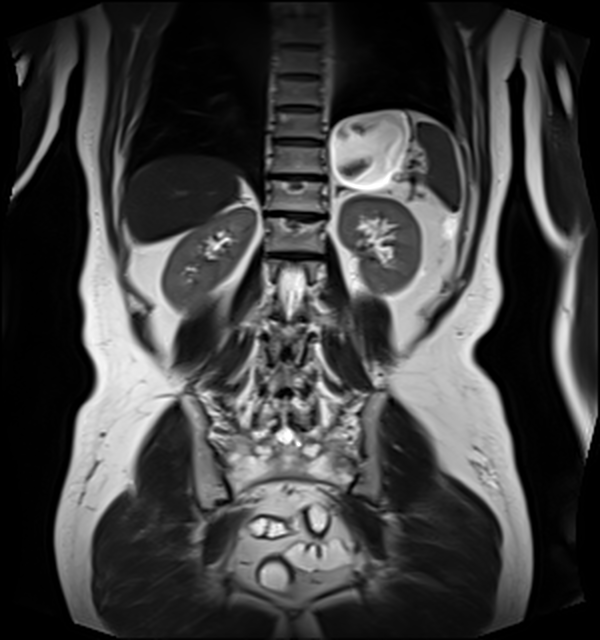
Bowel MRI (enterography), T2-weighted, coronal plane.
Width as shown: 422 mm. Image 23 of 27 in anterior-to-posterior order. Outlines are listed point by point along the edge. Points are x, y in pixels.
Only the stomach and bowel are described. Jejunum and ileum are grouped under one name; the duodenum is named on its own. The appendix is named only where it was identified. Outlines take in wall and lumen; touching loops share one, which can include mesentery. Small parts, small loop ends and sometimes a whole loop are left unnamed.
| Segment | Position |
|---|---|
| stomach | outline (382, 108) (399, 108) (411, 122) (411, 151) (403, 173) (391, 187) (381, 191) (358, 191) (340, 185) (332, 175) (328, 153) (328, 136) (334, 124) (352, 114) |
| sigmoid colon | outline (314, 502) (323, 504) (331, 516) (331, 529) (323, 539) (310, 539) (299, 527) (295, 533) (279, 539) (256, 539) (248, 531) (248, 522) (258, 514) (295, 518) (300, 508); outline (336, 540) (345, 544) (351, 558) (349, 563) (341, 567) (323, 571) (302, 571) (284, 559) (284, 552) (294, 542) (323, 544) |
| rectum | outline (270, 554) (283, 556) (283, 563) (290, 570) (295, 570) (295, 581) (289, 595) (268, 591) (256, 581) (256, 566) (262, 558) |